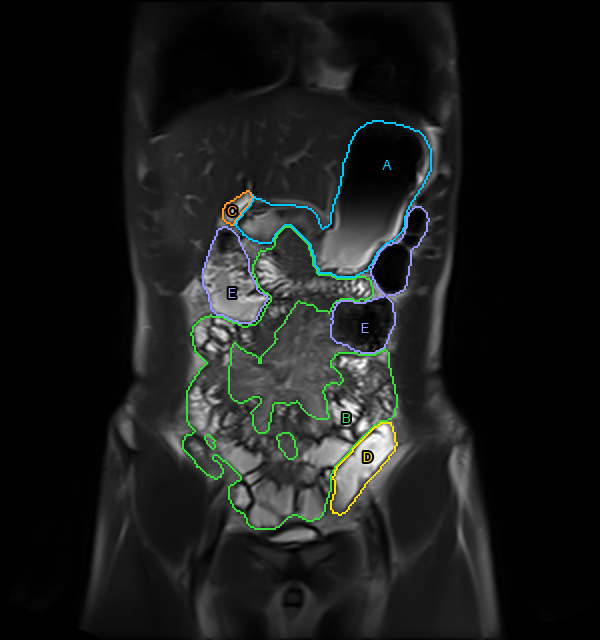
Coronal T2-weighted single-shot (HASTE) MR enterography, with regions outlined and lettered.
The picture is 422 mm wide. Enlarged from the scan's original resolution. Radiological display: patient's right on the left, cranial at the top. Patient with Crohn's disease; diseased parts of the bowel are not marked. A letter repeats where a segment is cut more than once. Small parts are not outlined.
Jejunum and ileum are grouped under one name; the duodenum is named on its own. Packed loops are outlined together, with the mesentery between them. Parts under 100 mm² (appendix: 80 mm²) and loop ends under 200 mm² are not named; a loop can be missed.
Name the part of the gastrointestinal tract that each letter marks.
A: stomach
B: small bowel
C: duodenum
D: sigmoid colon
E: transverse colon